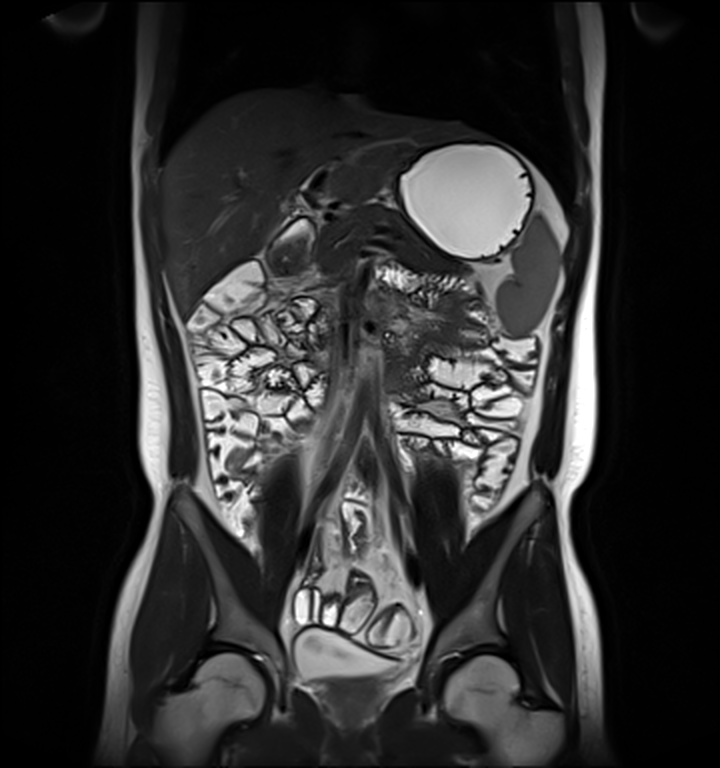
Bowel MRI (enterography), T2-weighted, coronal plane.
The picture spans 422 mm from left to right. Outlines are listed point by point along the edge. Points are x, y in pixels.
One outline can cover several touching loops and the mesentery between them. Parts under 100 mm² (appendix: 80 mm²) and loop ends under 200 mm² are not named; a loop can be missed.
This slice shows the stomach on both sides, the duodenum on both sides, the small bowel on both sides, the cecum on the right side, the ascending colon on the right side, the transverse colon on the right side, the descending colon on the left side and the sigmoid colon.
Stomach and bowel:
- Stomach: outline (292, 236) (303, 238) (306, 250) (313, 248) (313, 267) (307, 273) (302, 271) (291, 277) (276, 277) (264, 263) (264, 252) (268, 244) (277, 246); outline (456, 140) (485, 140) (509, 148) (525, 162) (535, 184) (533, 209) (521, 233) (503, 253) (491, 259) (466, 261) (436, 249) (418, 233) (396, 199) (396, 176) (418, 154)
- Duodenum: outline (296, 216) (311, 216) (315, 220) (315, 245) (306, 249) (304, 238) (297, 235) (272, 245) (270, 240) (276, 232); outline (380, 258) (397, 260) (419, 274) (419, 279) (403, 290) (405, 303) (395, 310) (389, 325) (378, 325) (373, 317) (362, 315) (362, 304) (368, 301) (368, 290) (376, 287) (372, 276)
- Small bowel: outline (296, 294) (317, 298) (327, 310) (325, 345) (309, 357) (327, 376) (329, 385) (325, 403) (317, 410) (311, 429) (305, 435) (286, 437) (276, 445) (269, 435) (260, 433) (262, 420) (257, 411) (235, 395) (206, 389) (196, 381) (194, 356) (218, 355) (204, 339) (210, 330) (236, 316) (259, 316); outline (256, 440) (257, 447) (265, 452) (265, 459) (254, 485) (234, 477) (226, 465) (226, 458) (238, 450) (251, 450); outline (312, 552) (321, 556) (325, 566) (315, 585) (326, 594) (337, 592) (341, 596) (337, 621) (331, 629) (321, 625) (298, 625) (292, 617) (292, 596) (304, 579); outline (354, 482) (361, 484) (371, 496) (375, 537) (364, 543) (359, 553) (346, 557) (340, 504) (344, 490); outline (428, 272) (473, 274) (479, 280) (489, 310) (491, 347) (507, 368) (509, 381) (523, 400) (523, 409) (517, 427) (490, 443) (479, 461) (454, 463) (424, 451) (416, 453) (413, 467) (406, 469) (396, 451) (386, 407) (394, 388) (382, 373) (386, 363) (382, 332) (391, 328) (396, 338) (409, 338) (406, 328) (428, 315) (410, 307) (404, 293) (420, 279) (420, 274), excluding the area inside outline (430, 402) (447, 402) (451, 411) (459, 418) (459, 421) (440, 417) (433, 411) (422, 407)
- Cecum: outline (216, 448) (220, 456) (227, 456) (225, 465) (234, 478) (255, 486) (255, 515) (251, 520) (249, 539) (238, 539) (226, 529) (224, 514) (214, 499) (206, 469) (206, 452)
- Ascending colon: outline (188, 334) (199, 334) (207, 342) (207, 355) (196, 357) (188, 349); outline (200, 386) (235, 396) (259, 414) (261, 427) (251, 449) (234, 449) (229, 455) (220, 455) (217, 447) (206, 451) (198, 403)
- Transverse colon: outline (250, 258) (259, 258) (267, 272) (265, 305) (255, 313) (238, 313) (231, 321) (214, 321) (213, 327) (188, 333) (186, 324) (198, 304) (202, 305) (202, 294) (236, 264)
- Descending colon: outline (520, 424) (527, 426) (527, 433) (513, 469) (482, 465) (480, 460) (484, 450) (504, 434) (511, 434); outline (494, 326) (499, 326) (510, 338) (528, 334) (539, 338) (541, 355) (531, 395) (522, 395) (510, 381) (508, 364) (492, 347)
- Sigmoid colon: outline (352, 568) (365, 572) (377, 592) (377, 607) (369, 621) (386, 606) (401, 602) (415, 622) (415, 635) (411, 641) (391, 649) (376, 649) (366, 643) (365, 627) (355, 635) (346, 635) (336, 629) (340, 606) (346, 597) (346, 578); outline (478, 462) (486, 468) (513, 470) (499, 501) (483, 515) (472, 513) (468, 505)